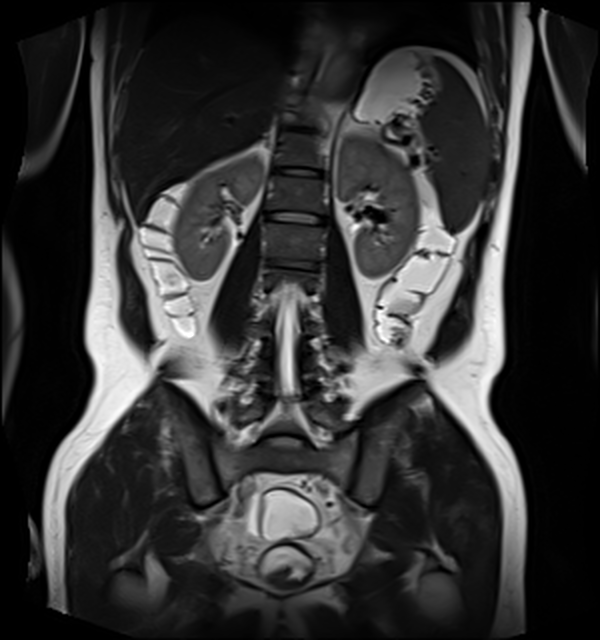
Coronal T2-weighted single-shot (HASTE) MR enterography.
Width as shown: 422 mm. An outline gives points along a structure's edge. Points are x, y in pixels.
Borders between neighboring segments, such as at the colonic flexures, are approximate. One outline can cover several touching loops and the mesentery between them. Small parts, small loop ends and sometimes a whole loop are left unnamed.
Seen on this image: the stomach on the patient's left, the ascending colon on the patient's right, the descending colon on the patient's left, the sigmoid colon and the rectum.
Gastrointestinal tract on this slice:
- Stomach: outline (396, 46) (415, 50) (431, 70) (437, 90) (431, 105) (407, 129) (354, 121) (350, 108) (368, 70) (382, 54)
- Ascending colon: outline (168, 186) (183, 188) (179, 217) (173, 226) (173, 241) (175, 261) (189, 280) (189, 295) (197, 316) (197, 333) (191, 339) (180, 337) (172, 329) (138, 243) (138, 224) (144, 219) (156, 194)
- Descending colon: outline (424, 204) (435, 208) (447, 231) (457, 238) (457, 247) (439, 287) (425, 300) (421, 313) (413, 318) (415, 329) (411, 337) (401, 349) (396, 349) (380, 343) (374, 335) (372, 310) (382, 282) (414, 251) (418, 216)
- Sigmoid colon: outline (274, 486) (293, 488) (317, 506) (321, 527) (311, 539) (280, 539) (270, 543) (248, 529) (250, 496)
- Rectum: outline (280, 540) (301, 544) (315, 558) (313, 577) (297, 589) (274, 589) (256, 573) (254, 566) (260, 554)